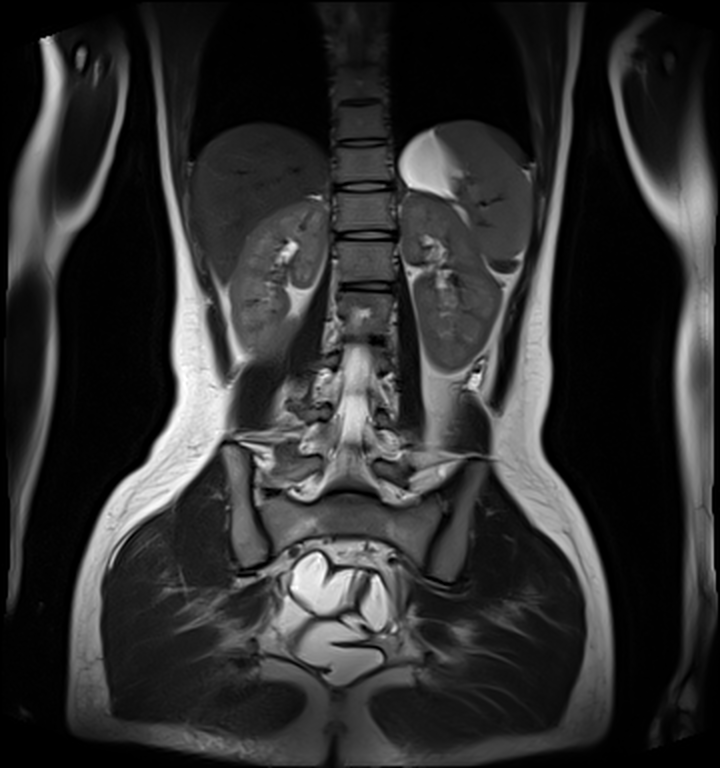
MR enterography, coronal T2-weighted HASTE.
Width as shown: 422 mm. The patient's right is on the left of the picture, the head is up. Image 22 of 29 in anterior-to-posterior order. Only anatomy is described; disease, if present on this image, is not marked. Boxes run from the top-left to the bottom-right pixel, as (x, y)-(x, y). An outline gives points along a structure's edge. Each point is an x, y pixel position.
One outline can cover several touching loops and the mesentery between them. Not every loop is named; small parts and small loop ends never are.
Seen on this image: the stomach on the left side, the descending colon on the left side, the sigmoid colon and the rectum.
Gastrointestinal tract on this slice:
- Stomach: box (398, 126)-(463, 201)
- Descending colon: outline (482, 354) (487, 354) (487, 361) (477, 391) (460, 389) (458, 380)
- Sigmoid colon: box (288, 550)-(369, 621)
- Rectum: outline (370, 570) (379, 572) (387, 582) (393, 617) (385, 629) (370, 633) (371, 639) (365, 643) (381, 646) (387, 652) (387, 663) (369, 677) (345, 689) (336, 689) (322, 683) (321, 669) (306, 669) (296, 661) (290, 644) (312, 618) (337, 622) (344, 610) (351, 610)